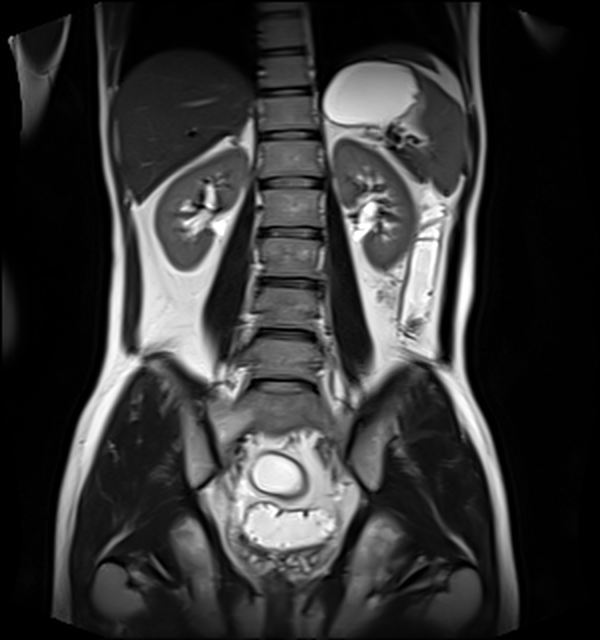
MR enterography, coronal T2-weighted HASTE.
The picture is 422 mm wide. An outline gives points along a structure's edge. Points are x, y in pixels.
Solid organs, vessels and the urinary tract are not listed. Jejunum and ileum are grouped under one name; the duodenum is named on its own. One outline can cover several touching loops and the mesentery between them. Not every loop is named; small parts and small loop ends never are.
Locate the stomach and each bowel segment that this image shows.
The slice passes through the stomach on the patient's left, the descending colon on the patient's left, the sigmoid colon and the rectum.
The stomach is seen at outline (358, 60) (401, 62) (415, 70) (421, 93) (403, 125) (390, 125) (385, 129) (342, 127) (322, 115) (320, 94) (324, 86) (340, 68).
Descending colon: outline (426, 186) (445, 200) (447, 213) (429, 315) (417, 339) (408, 339) (398, 331) (396, 310) (408, 254) (418, 233) (420, 192).
The sigmoid colon is seen at outline (256, 502) (273, 502) (280, 508) (321, 508) (335, 520) (335, 529) (321, 545) (301, 551) (282, 553) (254, 547) (244, 533) (244, 518) (246, 508).
The rectum lies in 2 separate regions: outline (266, 450) (291, 456) (303, 466) (307, 491) (301, 497) (282, 499) (254, 489) (248, 472) (256, 456); outline (272, 570) (281, 572) (289, 580) (291, 587) (287, 591) (283, 593) (264, 591) (262, 576).